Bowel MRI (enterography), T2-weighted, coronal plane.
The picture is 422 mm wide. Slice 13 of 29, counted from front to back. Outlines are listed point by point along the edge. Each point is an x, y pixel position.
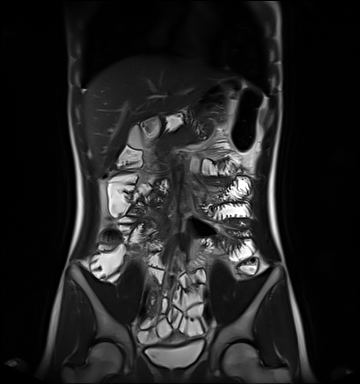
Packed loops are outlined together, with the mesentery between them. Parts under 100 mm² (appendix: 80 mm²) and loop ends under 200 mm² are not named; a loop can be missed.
The slice passes through the stomach, the duodenum, the jejunum/ileum on both sides, the cecum on the right side, the ascending colon on the right side, the transverse colon on both sides, the descending colon on the left side and the sigmoid colon.
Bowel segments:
- Stomach: outline (177, 111) (181, 111) (184, 114) (185, 123) (174, 132) (162, 132) (162, 117) (168, 113); outline (229, 80) (230, 91) (227, 95) (228, 99) (224, 104) (226, 120) (224, 123) (215, 126) (213, 132) (208, 138) (202, 139) (195, 132) (188, 118) (188, 109) (194, 102) (203, 98) (206, 93) (218, 83)
- Duodenum: outline (156, 114) (161, 116) (161, 133) (155, 139) (145, 141) (138, 124) (143, 119)
- Jejunum/ileum: outline (155, 178) (166, 178) (169, 183) (163, 205) (160, 208) (151, 208) (145, 215) (156, 223) (159, 237) (164, 245) (161, 258) (166, 265) (166, 269) (161, 287) (147, 270) (147, 252) (140, 248) (128, 249) (116, 225) (117, 220) (126, 215) (141, 196) (148, 193); outline (242, 166) (252, 178) (250, 195) (252, 219) (250, 227) (256, 251) (253, 255) (238, 262) (232, 262) (226, 255) (216, 256) (202, 253) (205, 258) (203, 267) (207, 275) (203, 317) (208, 330) (204, 335) (185, 338) (177, 343) (172, 343) (168, 340) (150, 345) (140, 343) (137, 339) (139, 323) (147, 315) (158, 315) (162, 292) (166, 292) (169, 300) (172, 297) (177, 284) (178, 261) (184, 264) (187, 272) (193, 271) (195, 269) (191, 266) (191, 264) (193, 259) (201, 252) (200, 239) (206, 236) (212, 237) (217, 233) (225, 234) (221, 225) (207, 219) (200, 208) (202, 202) (214, 202) (214, 196) (220, 189) (218, 186) (206, 184) (205, 180) (207, 177) (202, 174) (207, 177) (240, 176) (244, 172); outline (151, 292) (155, 292) (156, 302) (152, 307) (149, 308) (148, 296)
- Cecum: outline (97, 261) (111, 261) (122, 264) (119, 268) (119, 276) (115, 282) (102, 281) (91, 273) (89, 262)
- Ascending colon: outline (106, 217) (112, 217) (115, 220) (114, 223) (126, 250) (123, 263) (111, 260) (89, 261) (95, 250) (99, 235) (103, 230) (103, 220); outline (125, 145) (141, 149) (139, 150) (143, 152) (143, 158) (126, 164) (105, 183) (102, 178) (103, 174) (107, 171)
- Transverse colon: outline (143, 159) (142, 166) (134, 171) (138, 176) (138, 184) (146, 182) (151, 177) (154, 178) (150, 189) (146, 194) (141, 195) (124, 215) (117, 218) (111, 216) (107, 209) (107, 182) (126, 165); outline (219, 127) (224, 128) (226, 135) (225, 140) (229, 143) (231, 149) (237, 154) (239, 158) (243, 170) (242, 174) (207, 176) (202, 173) (194, 173) (190, 171) (188, 165) (189, 160) (193, 155) (198, 155) (204, 160) (211, 159) (216, 162) (221, 161) (224, 158) (214, 147) (215, 140) (218, 137) (216, 130); outline (232, 79) (237, 80) (242, 86) (241, 94) (234, 100) (231, 100) (228, 97) (231, 91) (229, 82)
- Descending colon: outline (245, 88) (250, 88) (260, 93) (262, 95) (262, 102) (256, 114) (255, 140) (248, 150) (240, 152) (233, 144) (230, 133) (238, 100)
- Sigmoid colon: outline (189, 217) (195, 217) (205, 223) (210, 224) (216, 232) (212, 236) (194, 236) (191, 234) (187, 250) (183, 251) (180, 247) (180, 241) (177, 237) (177, 234) (186, 229) (187, 227) (185, 221); outline (254, 256) (258, 257) (260, 260) (259, 268) (256, 273) (251, 276) (238, 274) (235, 268) (236, 265)